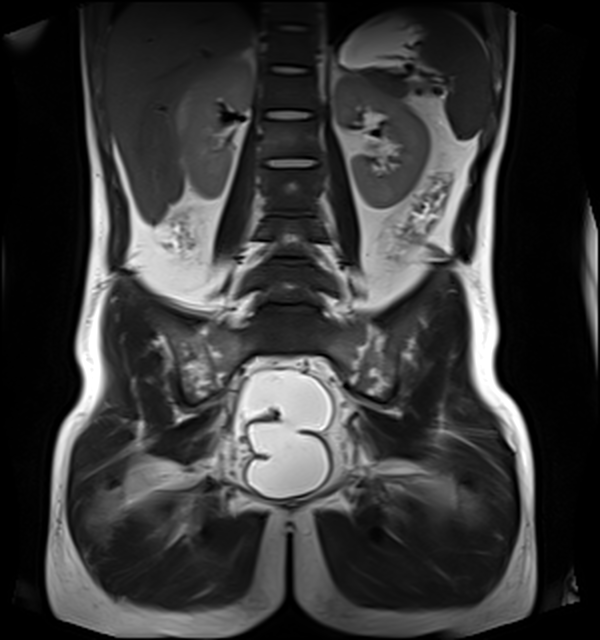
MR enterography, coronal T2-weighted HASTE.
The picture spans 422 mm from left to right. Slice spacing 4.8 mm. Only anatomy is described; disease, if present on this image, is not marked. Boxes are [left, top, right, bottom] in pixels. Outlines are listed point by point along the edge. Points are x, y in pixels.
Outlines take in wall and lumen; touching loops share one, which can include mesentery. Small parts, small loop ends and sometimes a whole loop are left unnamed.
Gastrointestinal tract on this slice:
- Stomach: box [336, 14, 425, 71]
- Ascending colon: box [156, 214, 183, 253]
- Descending colon: outline 440,170 449,172 453,178 445,211 423,241 406,243 402,239 402,228 408,212 428,189 432,176
- Sigmoid colon: box [236, 366, 281, 419]
- Rectum: box [240, 368, 335, 501]